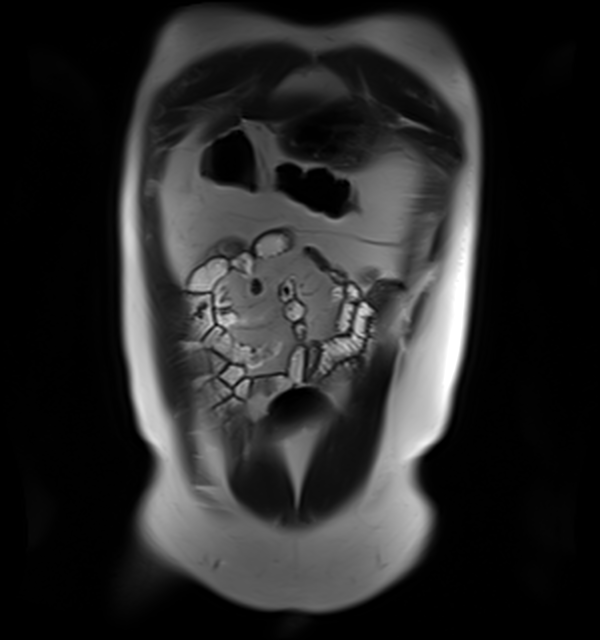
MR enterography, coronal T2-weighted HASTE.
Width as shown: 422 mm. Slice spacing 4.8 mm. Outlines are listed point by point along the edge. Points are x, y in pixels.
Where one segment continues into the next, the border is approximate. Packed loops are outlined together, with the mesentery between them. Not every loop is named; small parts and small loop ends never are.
This slice shows the stomach, the small bowel on both sides of the midline, the transverse colon on both sides of the midline and the sigmoid colon.
The stomach occupies outline 344,98 363,100 391,134 391,143 377,154 371,165 361,171 344,171 325,161 302,161 284,153 280,145 280,132 284,126 321,114 330,102.
The small bowel is seen at outline 272,228 291,230 293,247 273,257 256,259 251,275 230,271 223,283 233,307 241,308 265,302 282,280 291,278 295,295 307,310 304,344 312,340 327,340 338,333 336,318 340,307 340,302 330,293 334,285 332,280 304,255 302,250 306,246 315,248 332,268 343,270 364,292 374,284 364,283 356,272 364,266 379,266 380,280 403,282 411,297 397,300 397,313 391,325 383,335 367,342 361,354 363,365 351,377 332,375 323,383 302,383 285,393 264,395 256,391 239,411 232,413 218,427 214,416 208,413 200,399 206,380 214,374 202,373 198,369 194,356 204,346 192,341 186,333 190,317 184,303 186,278 194,269 196,260 220,240 239,238 249,246 256,236, excluding the area inside outline 280,308 291,326 293,337 299,343 289,352 283,371 250,375 248,372 261,368 275,358 286,342 280,339 269,349 254,347 249,343 236,341 228,330 232,326 263,328 274,319.
Transverse colon, 2 separate parts: outline 236,128 249,136 255,150 259,189 253,193 239,187 218,185 202,177 198,169 202,152 218,136; outline 282,162 293,162 304,170 323,166 332,174 349,180 357,198 357,209 339,219 330,219 288,199 274,189 274,168.
The sigmoid colon is seen at outline 294,388 321,390 327,398 327,411 302,419 291,427 276,427 268,419 268,404 276,396.